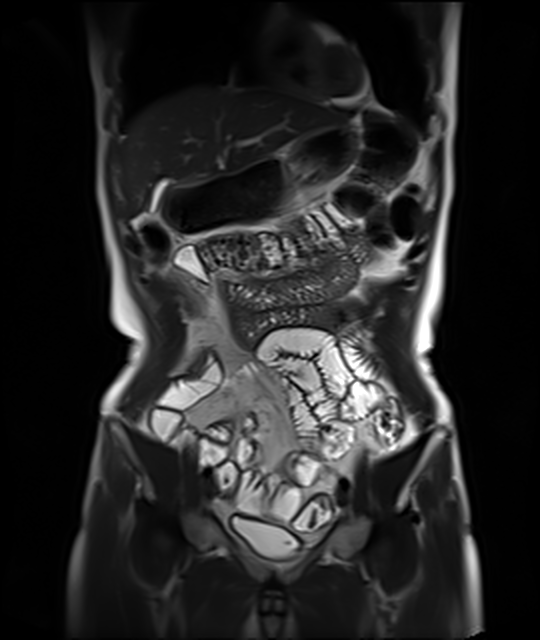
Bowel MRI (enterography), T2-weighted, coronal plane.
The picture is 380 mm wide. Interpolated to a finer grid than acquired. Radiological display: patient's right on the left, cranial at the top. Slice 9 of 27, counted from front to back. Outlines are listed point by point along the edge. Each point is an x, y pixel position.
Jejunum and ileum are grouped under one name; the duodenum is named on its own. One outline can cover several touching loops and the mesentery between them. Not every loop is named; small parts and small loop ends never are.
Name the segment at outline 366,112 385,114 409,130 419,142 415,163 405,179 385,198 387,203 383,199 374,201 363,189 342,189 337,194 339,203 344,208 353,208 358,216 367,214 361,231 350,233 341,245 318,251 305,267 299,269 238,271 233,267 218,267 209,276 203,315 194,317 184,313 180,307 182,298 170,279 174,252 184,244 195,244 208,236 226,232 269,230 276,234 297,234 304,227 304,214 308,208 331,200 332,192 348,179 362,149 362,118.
Transverse colon.
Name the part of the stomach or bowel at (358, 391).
Small intestine.
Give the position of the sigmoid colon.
Outline 316,492 329,494 335,508 333,519 317,531 298,533 288,522 300,506.
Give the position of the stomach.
Outline 330,128 345,128 357,136 353,161 345,171 329,181 311,185 292,183 285,192 279,215 259,225 220,227 195,235 182,235 164,221 160,213 160,198 170,184 197,186 270,156 287,160 298,142.
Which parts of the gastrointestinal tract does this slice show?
The slice passes through the stomach on both sides, the small intestine on both sides, the ascending colon on the right side, the transverse colon on both sides, the descending colon on the left side and the sigmoid colon.